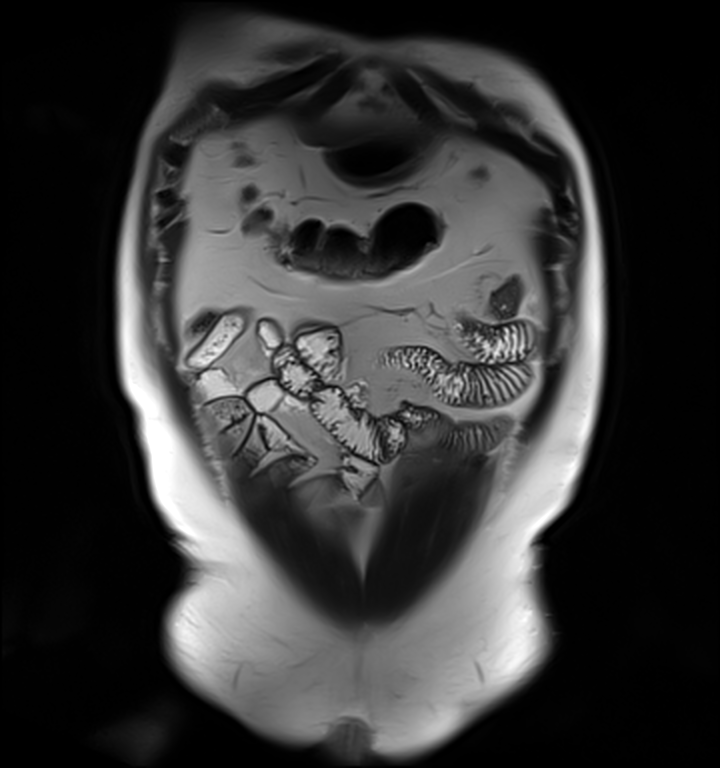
Coronal T2-weighted single-shot (HASTE) MR enterography.
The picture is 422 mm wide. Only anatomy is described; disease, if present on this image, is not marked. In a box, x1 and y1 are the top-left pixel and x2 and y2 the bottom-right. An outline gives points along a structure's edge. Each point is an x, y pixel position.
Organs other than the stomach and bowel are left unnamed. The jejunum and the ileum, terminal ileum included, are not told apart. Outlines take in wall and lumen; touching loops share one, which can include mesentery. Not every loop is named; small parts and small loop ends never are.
This slice shows the stomach, the small intestine on both sides and the transverse colon on both sides.
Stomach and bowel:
- Stomach: box x1=322 y1=126 x2=443 y2=187
- Small intestine: outline 204,306 222,312 236,306 253,310 251,325 243,337 209,364 223,370 240,388 269,378 272,373 268,358 262,355 260,338 252,329 260,318 271,316 286,336 300,324 329,322 343,330 343,377 357,376 369,388 367,405 361,409 370,420 385,414 398,400 429,400 478,426 511,412 515,415 509,437 499,447 487,451 474,447 462,453 420,429 377,472 375,485 354,499 340,485 342,446 312,419 312,410 268,409 290,436 321,461 291,485 252,477 240,471 228,457 216,428 200,409 202,398 194,387 198,372 184,363 194,345 186,339 184,326; box x1=376 y1=316 x2=543 y2=401; box x1=490 y1=276 x2=525 y2=317
- Transverse colon: box x1=228 y1=140 x2=257 y2=171; outline 252,178 257,178 265,190 265,199 277,208 279,221 290,228 302,218 319,218 326,224 349,224 365,236 372,229 372,222 377,222 378,216 392,204 425,202 441,218 443,235 435,251 409,271 379,281 326,283 276,263 255,237 246,237 240,231 236,225 240,214 234,190 242,180